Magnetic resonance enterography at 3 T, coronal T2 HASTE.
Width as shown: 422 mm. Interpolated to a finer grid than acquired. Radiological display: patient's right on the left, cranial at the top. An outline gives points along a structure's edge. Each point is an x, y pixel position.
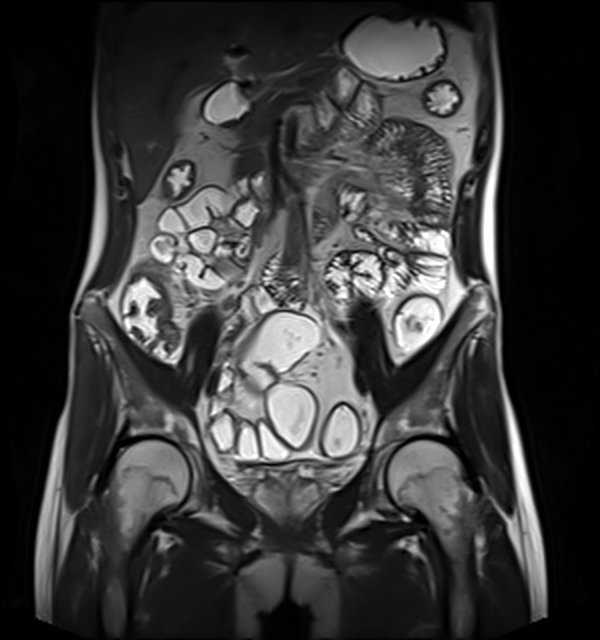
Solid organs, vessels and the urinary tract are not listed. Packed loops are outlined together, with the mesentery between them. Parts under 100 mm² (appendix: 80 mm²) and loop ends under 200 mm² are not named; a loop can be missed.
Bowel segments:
- Stomach: outline 224,80 237,82 251,102 251,111 233,125 212,125 202,117 200,104 210,90; outline 372,14 388,18 419,16 439,24 447,42 447,55 441,67 425,77 403,83 374,79 352,67 340,51 340,38 358,20
- Duodenum: outline 256,170 267,172 265,193 263,195 250,195 247,191 238,193 234,189 234,180; outline 322,96 333,104 339,116 339,125 329,139 312,145 308,140 312,132 318,131 316,104 322,107
- Small intestine: outline 208,184 233,188 238,194 247,192 261,206 261,213 251,228 253,255 245,283 255,284 268,258 281,254 281,267 299,274 307,286 313,313 306,315 287,309 266,313 246,327 227,352 227,359 237,376 227,409 242,420 265,420 273,437 287,450 283,459 238,459 233,453 218,453 208,433 210,376 222,361 218,348 222,341 226,302 237,296 242,288 224,287 207,297 200,297 192,305 182,274 176,273 169,263 152,257 148,249 150,240 158,233 158,214 168,206 187,200; outline 164,298 171,302 173,319 181,332 183,351 175,365 154,357 168,353 160,331 160,316 150,307 152,302; outline 312,206 319,208 326,216 335,218 333,227 326,231 317,243 314,243 314,218 316,214; outline 340,68 349,68 358,78 377,88 384,118 411,118 427,124 449,144 453,154 453,243 447,285 437,295 423,289 408,289 389,303 358,295 347,307 338,309 324,287 324,268 334,254 340,250 372,249 371,243 354,237 354,224 369,230 380,242 401,248 402,244 390,237 390,226 412,219 406,204 382,185 378,175 382,160 360,149 360,136 353,129 344,131 342,116 334,103 338,91 336,72; outline 346,178 363,188 367,194 363,213 353,221 344,219 346,216 338,213 336,203 338,192 334,189 334,184
- Cecum: outline 132,310 148,316 159,316 159,331 167,350 165,355 148,353 124,329 122,318 125,320
- Ascending colon: outline 140,264 145,264 161,278 167,297 149,304 153,315 132,309 124,319 118,315 120,292 130,277 130,272; outline 180,156 193,158 195,185 181,201 168,201 164,199 160,189 162,174
- Transverse colon: outline 440,78 451,80 463,94 461,107 451,117 430,115 422,105 424,88
- Descending colon: outline 410,294 433,296 443,308 443,321 439,331 423,345 400,349 394,345 390,320 400,300
- Sigmoid colon: outline 280,310 311,316 321,328 319,343 281,376 288,382 307,386 315,394 319,406 313,439 307,447 297,451 286,449 274,437 266,421 262,394 242,381 238,367 238,346 248,330 258,318; outline 338,402 347,402 357,410 361,418 361,441 353,455 345,459 330,459 318,449 318,434 328,412